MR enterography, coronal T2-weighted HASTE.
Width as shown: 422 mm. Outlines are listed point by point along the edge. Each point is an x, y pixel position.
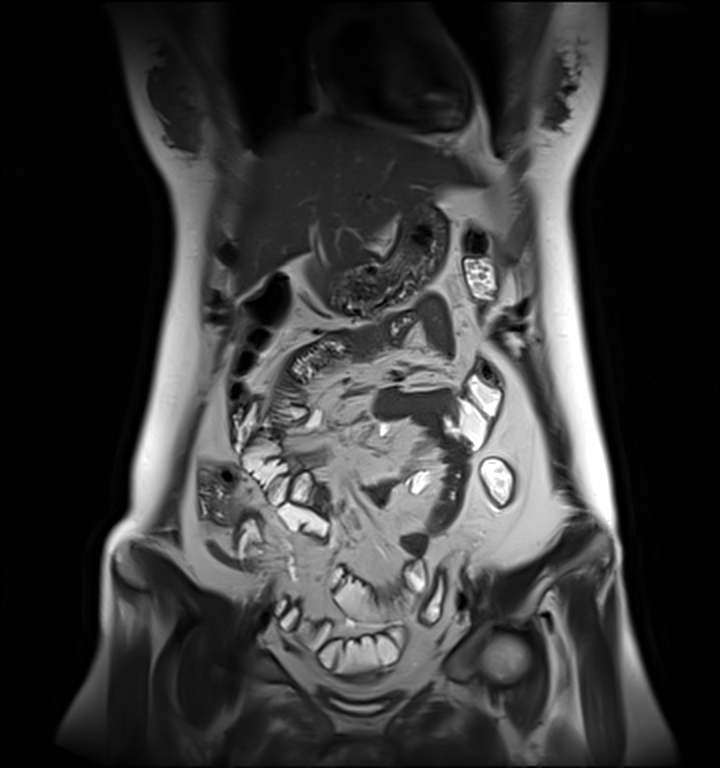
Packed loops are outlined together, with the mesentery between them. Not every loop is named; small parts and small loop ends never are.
This slice shows the stomach, the small bowel on both sides of the midline, the appendix to the right of the midline, the ascending colon to the right of the midline, the transverse colon on both sides of the midline, the descending colon to the left of the midline and the sigmoid colon to the left of the midline.
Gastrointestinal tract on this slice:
- Stomach: outline 430,194 449,220 451,247 439,275 416,289 407,301 394,303 375,317 352,317 324,307 306,279 306,264 314,258 349,264 362,250 385,258 394,247 398,224 406,210
- Small bowel: outline 230,492 242,506 257,510 265,520 265,553 261,559 253,553 232,555 226,551 230,547 230,530 226,529 228,516 224,500; outline 428,292 443,296 447,304 455,338 455,355 451,359 428,347 418,323 401,347 386,349 373,361 338,359 331,369 320,371 305,386 309,403 323,412 329,427 311,433 292,431 285,436 283,447 286,454 325,452 325,463 314,467 313,475 331,492 331,533 327,543 320,543 299,531 288,531 258,484 242,471 238,456 230,447 228,400 241,404 248,392 269,398 286,356 313,340 314,332 353,328 364,320 407,310; outline 392,384 406,390 461,390 459,407 443,418 441,429 455,438 464,456 471,458 469,479 457,517 445,531 429,538 423,556 429,574 427,587 405,618 409,637 401,657 389,667 336,675 316,661 313,651 278,627 274,602 282,594 299,598 304,616 312,620 327,616 335,622 336,636 359,636 378,629 373,623 346,623 330,595 328,572 334,564 345,564 376,588 397,582 410,557 398,540 408,532 426,529 426,520 440,497 446,469 442,452 433,443 426,443 419,425 409,419 388,425 372,417 370,406 376,392; outline 418,468 431,470 431,483 421,493 414,495 403,483 398,483 393,486 383,507 370,501 366,493 370,486 382,480 401,478
- Appendix: outline 206,540 213,540 232,556 247,556 257,565 252,565 251,571 226,567 204,551
- Ascending colon: outline 202,462 231,464 237,474 233,489 214,503 205,517 200,517 198,511 198,468
- Transverse colon: outline 272,272 287,274 291,282 291,311 285,323 273,332 271,341 257,354 255,365 241,376 247,395 241,403 234,403 226,395 226,384 242,329 240,302; outline 478,356 499,368 505,380 505,397 487,443 468,457 456,438 444,433 442,422 460,407 466,370; outline 466,220 477,220 493,230 515,258 505,272 499,299 485,312 483,323 478,323 476,306 470,301 462,275 460,234
- Descending colon: outline 488,456 505,460 515,472 515,497 497,513 486,509 478,473 480,462
- Sigmoid colon: outline 442,560 449,568 449,591 443,615 435,625 424,627 416,621 416,612 430,589 434,570